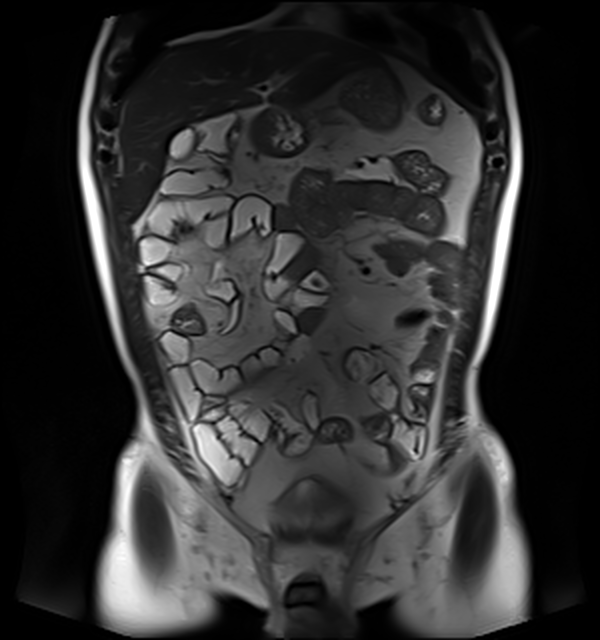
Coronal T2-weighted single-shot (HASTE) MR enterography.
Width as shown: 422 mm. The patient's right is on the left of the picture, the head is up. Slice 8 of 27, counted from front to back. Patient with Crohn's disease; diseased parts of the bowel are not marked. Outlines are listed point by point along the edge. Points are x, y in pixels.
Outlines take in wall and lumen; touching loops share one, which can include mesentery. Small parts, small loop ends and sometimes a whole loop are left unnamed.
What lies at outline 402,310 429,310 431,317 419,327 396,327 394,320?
Sigmoid colon.
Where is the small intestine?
Outline 402,148 425,152 432,164 449,174 449,185 441,196 447,214 447,229 441,239 461,250 461,267 453,270 459,276 459,309 451,314 453,325 447,332 439,360 427,420 429,435 425,455 419,461 412,461 389,443 378,445 368,437 362,420 380,410 370,399 366,384 352,381 344,373 342,358 346,350 354,346 371,350 395,378 401,393 406,393 412,383 408,368 424,347 430,318 446,304 430,295 424,279 428,268 423,263 414,265 407,275 396,277 386,269 384,260 376,253 376,246 392,238 428,240 402,227 387,211 344,211 337,227 327,235 318,237 305,232 317,252 317,267 331,278 333,284 323,315 293,346 291,357 286,357 281,365 248,379 235,397 264,410 276,404 295,410 302,394 311,390 319,398 321,417 345,418 353,426 353,439 345,443 316,441 307,453 299,457 284,457 273,441 266,441 255,463 247,470 247,479 241,487 228,489 220,485 196,455 190,426 166,377 166,358 156,343 156,336 168,327 170,314 176,306 191,302 207,326 205,335 191,338 194,358 205,358 221,368 239,364 244,356 269,344 276,337 272,312 284,305 268,301 260,285 262,268 270,255 274,236 264,239 250,231 225,249 216,251 204,243 199,229 192,229 177,242 171,254 172,260 189,264 189,273 177,282 177,301 169,307 154,307 146,301 140,283 144,266 138,263 136,242 142,235 142,218 158,198 189,198 214,190 227,190 238,198 251,194 269,200 274,206 287,206 290,184 302,168 327,170 334,184 346,178 369,178 411,188 394,167 394,156; outline 214,262 223,264 227,275 237,284 243,296 239,323 233,331 225,335 218,333 218,324 226,317 228,310 223,303 208,297 204,291.
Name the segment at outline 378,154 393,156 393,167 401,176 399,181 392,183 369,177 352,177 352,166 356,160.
Transverse colon.
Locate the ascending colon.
Outline 192,168 223,168 231,176 231,185 225,191 214,189 189,197 166,197 156,193 156,184 168,172; outline 216,114 235,114 239,118 237,137 225,163 218,163 209,153 200,153 196,149 198,134 194,131 194,124.
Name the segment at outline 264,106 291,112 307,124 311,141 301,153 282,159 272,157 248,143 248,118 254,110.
Stomach.
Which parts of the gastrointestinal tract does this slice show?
The slice passes through the stomach on both sides of the midline, the small intestine on both sides of the midline, the ascending colon on the patient's right, the transverse colon on the patient's left and the sigmoid colon on the patient's left.